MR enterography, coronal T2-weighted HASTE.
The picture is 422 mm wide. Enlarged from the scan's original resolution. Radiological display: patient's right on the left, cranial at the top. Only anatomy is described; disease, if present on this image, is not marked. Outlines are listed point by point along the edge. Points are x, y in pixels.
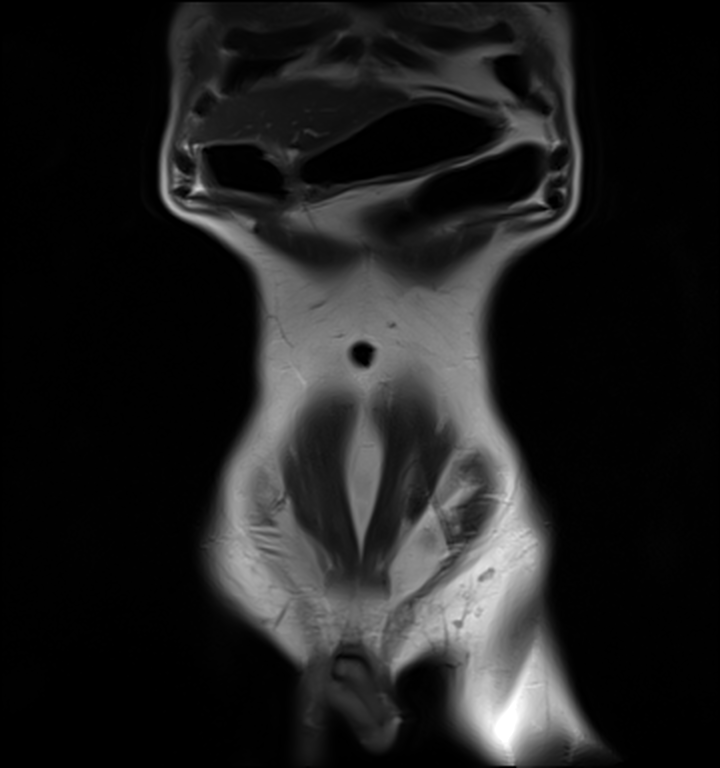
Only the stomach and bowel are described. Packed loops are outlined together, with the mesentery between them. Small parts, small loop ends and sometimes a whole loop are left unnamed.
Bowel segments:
- Stomach: outline (424, 96) (445, 96) (499, 114) (507, 124) (505, 137) (493, 149) (473, 159) (423, 177) (401, 183) (362, 185) (305, 205) (282, 207) (267, 197) (218, 189) (206, 181) (202, 154) (208, 144) (255, 144) (269, 152) (285, 170) (300, 156) (339, 140) (382, 112)
- Transverse colon: outline (514, 146) (539, 146) (545, 152) (543, 177) (531, 197) (501, 209) (470, 211) (397, 239) (386, 239) (364, 227) (362, 214) (370, 206) (407, 198) (434, 176) (465, 168)